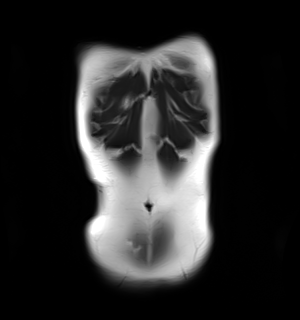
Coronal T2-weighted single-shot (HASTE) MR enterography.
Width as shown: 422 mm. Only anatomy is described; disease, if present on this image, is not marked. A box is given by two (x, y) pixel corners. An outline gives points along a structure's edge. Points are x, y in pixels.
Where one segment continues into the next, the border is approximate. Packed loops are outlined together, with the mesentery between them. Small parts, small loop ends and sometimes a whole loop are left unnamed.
None of the segments from stomach to rectum is seen here.